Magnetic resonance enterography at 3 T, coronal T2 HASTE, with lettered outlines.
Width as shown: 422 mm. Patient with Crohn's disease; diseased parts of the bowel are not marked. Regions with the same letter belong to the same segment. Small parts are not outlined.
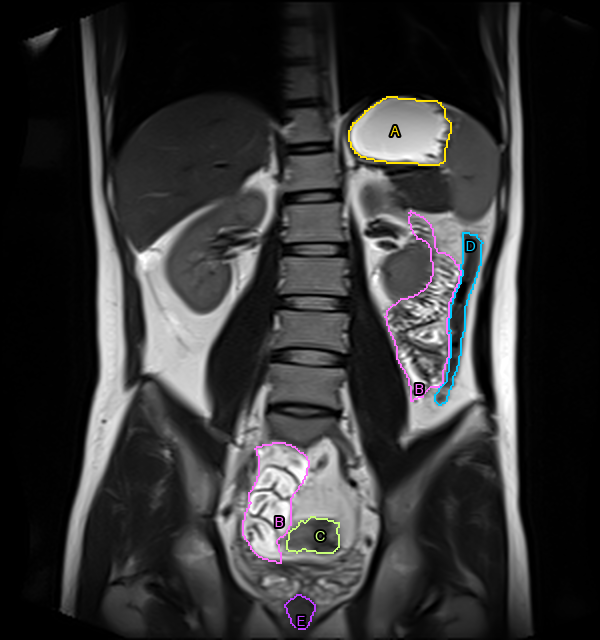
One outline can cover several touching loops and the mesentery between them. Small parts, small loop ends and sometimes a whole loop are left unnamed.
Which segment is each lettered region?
A: stomach
B: small intestine
C: sigmoid colon
D: descending colon
E: rectum